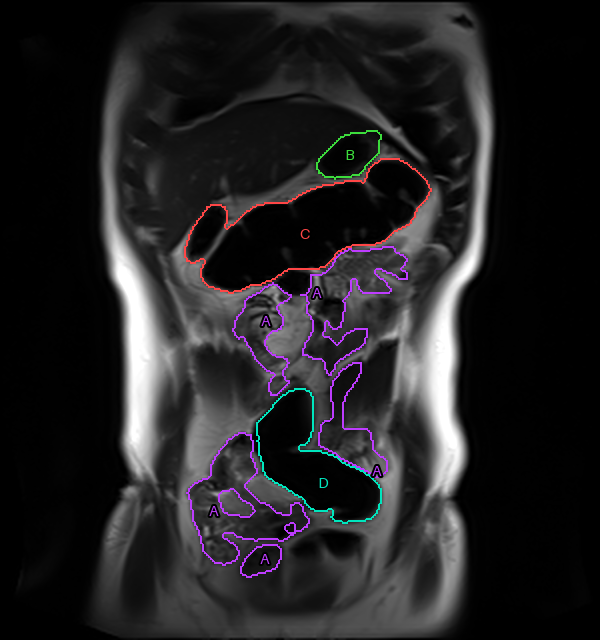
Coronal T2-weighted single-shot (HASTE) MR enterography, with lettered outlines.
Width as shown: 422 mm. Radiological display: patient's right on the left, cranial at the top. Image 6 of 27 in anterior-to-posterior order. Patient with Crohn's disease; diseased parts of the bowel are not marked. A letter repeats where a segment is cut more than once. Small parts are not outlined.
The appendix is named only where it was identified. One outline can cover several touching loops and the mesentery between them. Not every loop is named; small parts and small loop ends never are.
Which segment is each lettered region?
A: small intestine (jejunum and ileum)
B: stomach
C: transverse colon
D: sigmoid colon